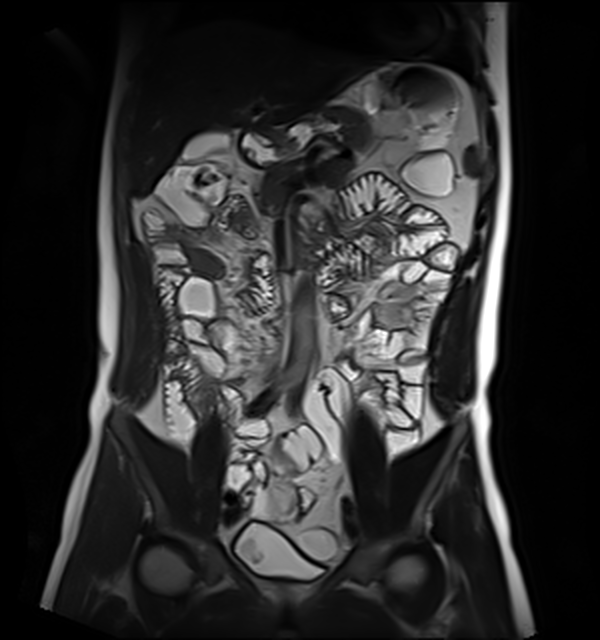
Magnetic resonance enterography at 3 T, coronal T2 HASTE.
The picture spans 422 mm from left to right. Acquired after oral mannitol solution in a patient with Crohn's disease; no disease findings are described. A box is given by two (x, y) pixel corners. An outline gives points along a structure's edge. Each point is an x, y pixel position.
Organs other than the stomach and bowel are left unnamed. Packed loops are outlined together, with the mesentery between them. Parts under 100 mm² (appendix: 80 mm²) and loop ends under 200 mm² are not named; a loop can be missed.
{"stomach": "outline (328, 106) (353, 108) (371, 122) (371, 145) (365, 151) (356, 151) (349, 145) (336, 145) (323, 137) (316, 137) (301, 153) (284, 157) (265, 169) (254, 169) (240, 159) (236, 151) (236, 140) (244, 128) (269, 126) (279, 132) (292, 122) (307, 118)", "duodenum": "outline (320, 220) (329, 224) (328, 232) (341, 236) (343, 241) (329, 259) (316, 267) (313, 263) (304, 261) (304, 250) (318, 243) (314, 237) (314, 226); box (332, 184)-(357, 227)", "small intestine": "outline (228, 192) (237, 192) (247, 198) (255, 216) (257, 237) (244, 239) (233, 231) (224, 231) (209, 249) (223, 258) (227, 270) (225, 277) (216, 281) (190, 273) (175, 286) (173, 311) (179, 320) (181, 349) (208, 378) (219, 382) (213, 395) (222, 388) (237, 390) (245, 406) (245, 417) (249, 420) (257, 416) (258, 420) (265, 420) (273, 426) (275, 439) (271, 449) (285, 456) (290, 476) (299, 476) (293, 485) (282, 481) (271, 486) (273, 497) (267, 507) (275, 521) (258, 519) (246, 513) (250, 508) (244, 505) (242, 496) (228, 493) (224, 460) (230, 444) (226, 439) (222, 412) (217, 407) (215, 415) (206, 415) (199, 420) (197, 431) (189, 441) (172, 439) (162, 417) (162, 356) (166, 332) (156, 297) (156, 264) (144, 239) (140, 216) (148, 208) (157, 208) (190, 228) (203, 228) (210, 223) (210, 214) (228, 197); outline (260, 248) (265, 248) (271, 254) (275, 309) (271, 313) (255, 317) (229, 312) (239, 330) (241, 341) (239, 347) (229, 356) (228, 363) (226, 354) (210, 345) (206, 324) (218, 311) (218, 298) (222, 308) (234, 305) (234, 294) (248, 283) (248, 258); outline (370, 170) (383, 172) (399, 184) (412, 202) (439, 212) (449, 224) (449, 239) (459, 246) (459, 259) (449, 295) (431, 328) (423, 421) (411, 429) (396, 427) (383, 407) (378, 409) (350, 401) (341, 422) (343, 457) (339, 463) (334, 463) (328, 459) (327, 453) (324, 457) (320, 436) (302, 415) (302, 398) (308, 382) (320, 368) (333, 366) (336, 356) (348, 348) (353, 350) (355, 361) (366, 370) (396, 369) (393, 361) (366, 355) (364, 344) (354, 337) (356, 320) (362, 310) (378, 297) (380, 282) (375, 279) (348, 281) (341, 291) (353, 298) (353, 311) (339, 323) (330, 321) (328, 310) (322, 303) (322, 288) (318, 285) (322, 270) (334, 259) (344, 238) (349, 238) (364, 223) (358, 223) (354, 188) (350, 182), minus the area inside outline (388, 322) (397, 322) (399, 325) (397, 327) (386, 327)", "cecum": "outline (186, 342) (201, 342) (217, 348) (227, 358) (229, 373) (221, 381) (206, 375) (182, 349)", "ascending colon": "outline (206, 156) (227, 156) (231, 160) (227, 197) (211, 210) (207, 225) (190, 227) (174, 219) (152, 199) (152, 184) (172, 164) (193, 162); outline (190, 274) (217, 282) (217, 311) (205, 324) (209, 345) (201, 341) (180, 343) (180, 320) (174, 311) (176, 286)", "transverse colon": "outline (412, 64) (435, 68) (451, 79) (416, 95) (407, 105) (397, 109) (386, 107) (377, 115) (368, 115) (362, 101) (364, 82) (377, 80) (378, 74) (386, 70)", "descending colon": "box (384, 422)-(421, 453); box (398, 80)-(461, 197)", "sigmoid colon": "box (268, 482)-(315, 523); outline (302, 422) (319, 436) (323, 444) (323, 459) (307, 473) (290, 475) (286, 456) (272, 448) (274, 440) (282, 432) (287, 432); box (296, 526)-(339, 563)"}